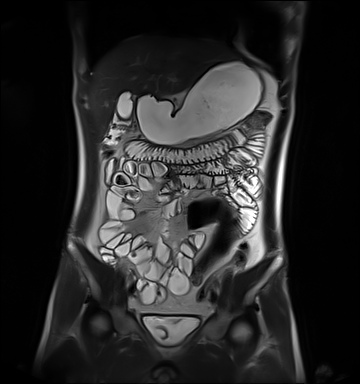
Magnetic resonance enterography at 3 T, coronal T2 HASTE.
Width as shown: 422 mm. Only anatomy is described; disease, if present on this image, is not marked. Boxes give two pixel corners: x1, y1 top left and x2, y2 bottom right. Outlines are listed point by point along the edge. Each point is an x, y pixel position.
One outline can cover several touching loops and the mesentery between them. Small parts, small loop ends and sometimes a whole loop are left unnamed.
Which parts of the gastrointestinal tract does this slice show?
Seen on this image: the stomach on both sides, the small bowel on both sides, the ascending colon on the right side, the transverse colon on the left side, the descending colon on the left side and the sigmoid colon.
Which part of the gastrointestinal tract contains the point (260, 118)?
Transverse colon.
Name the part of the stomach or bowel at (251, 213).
Small bowel.
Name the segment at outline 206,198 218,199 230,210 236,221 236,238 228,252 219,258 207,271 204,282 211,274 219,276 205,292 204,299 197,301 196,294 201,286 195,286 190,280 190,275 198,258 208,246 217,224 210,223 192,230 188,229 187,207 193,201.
Sigmoid colon.
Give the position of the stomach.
Box x1=135 y1=59 x2=265 y2=145.